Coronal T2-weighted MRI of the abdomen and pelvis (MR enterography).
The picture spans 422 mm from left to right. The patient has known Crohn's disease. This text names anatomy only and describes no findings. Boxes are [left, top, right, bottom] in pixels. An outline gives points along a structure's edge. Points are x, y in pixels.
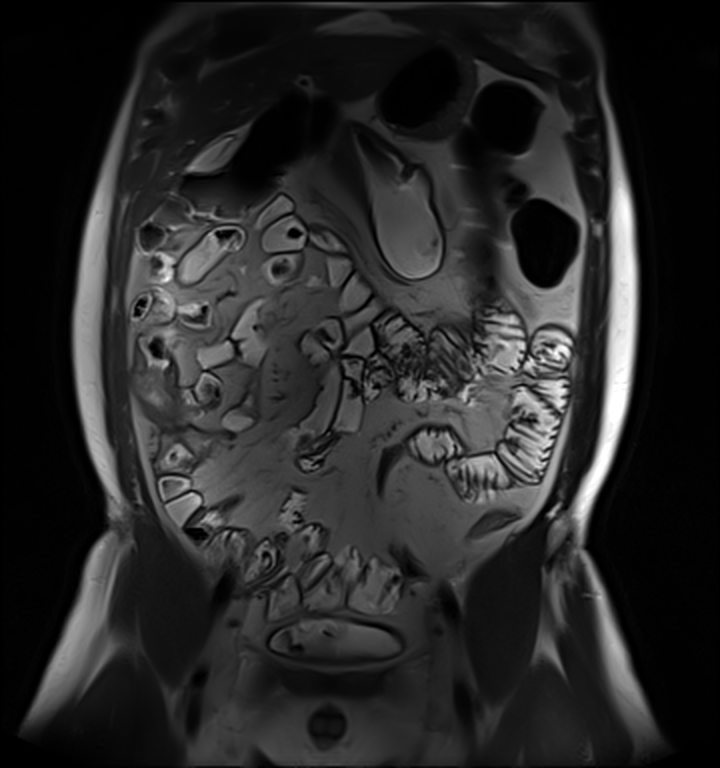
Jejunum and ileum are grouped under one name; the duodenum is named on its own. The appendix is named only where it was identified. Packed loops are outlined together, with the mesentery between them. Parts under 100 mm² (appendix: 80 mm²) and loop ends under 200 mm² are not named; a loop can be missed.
Seen on this image: the stomach, the small intestine on both sides, the ascending colon on the right side, the transverse colon on both sides, the descending colon on the left side and the sigmoid colon on the left side.
The stomach lies in 2 separate regions: outline 342,120 377,130 431,174 435,205 445,230 445,259 435,275 419,281 398,279 380,259 362,206 324,157; box [376, 44, 473, 141].
The small intestine appears in 2 parts: outline 222,222 245,226 249,230 247,245 228,255 203,281 184,289 181,295 217,304 219,319 226,328 244,302 260,296 269,302 273,319 267,330 265,377 257,390 261,396 257,421 247,431 231,437 218,431 220,412 240,403 252,369 243,363 226,365 219,372 223,380 221,405 205,418 207,427 215,434 215,447 195,472 193,483 208,506 230,496 241,496 245,504 243,517 254,540 278,531 282,502 292,490 301,490 305,494 303,517 327,528 327,547 332,552 353,546 364,556 377,556 395,564 403,580 403,597 389,615 368,617 344,609 327,615 300,613 277,623 266,621 264,602 242,585 233,569 212,561 203,549 186,539 168,519 156,495 150,467 154,426 144,415 134,387 140,324 132,317 132,304 148,287 150,250 185,248 198,234, minus the area inside outline 188,334 211,334 209,339 200,341 193,348 193,375 186,375 180,365 180,358 190,345 and outline 292,546 299,550 299,563 295,567 286,559 286,550; outline 280,194 293,200 295,213 306,224 339,232 349,242 357,269 375,293 422,330 436,324 465,326 470,319 474,290 497,284 521,314 528,332 550,322 563,324 573,332 571,403 549,469 539,483 498,491 481,505 468,503 456,495 441,467 424,465 407,453 399,456 383,483 378,483 382,452 401,444 422,424 449,424 472,454 491,450 504,433 508,394 514,384 522,381 519,375 490,375 482,379 473,390 471,403 448,397 416,405 398,399 386,389 365,406 361,427 355,433 342,435 329,448 321,471 302,473 296,467 296,454 288,451 286,434 306,417 320,382 328,375 327,369 312,367 300,355 296,340 306,328 336,313 336,292 327,287 310,289 301,281 278,291 264,279 260,271 264,252 250,222 266,202, minus the area inside outline 308,250 315,250 316,252 319,252 321,254 321,261 319,262 319,269 306,273.
Ascending colon: outline 182,178 189,180 203,196 201,199 209,204 219,223 189,233 180,231 173,243 163,249 142,247 142,228 154,221 166,196 172,195 170,192.
Transverse colon, 2 separate parts: outline 290,94 329,98 339,114 333,133 323,149 294,165 283,176 281,185 247,217 220,223 190,178 219,172 250,126 270,106; outline 500,78 525,84 541,98 545,111 533,145 509,160 501,204 505,220 501,265 491,281 482,283 462,265 460,244 468,220 452,138 482,86.
The descending colon is seen at box [506, 178, 579, 287].
Sigmoid colon, 2 separate parts: outline 396,544 409,548 423,564 429,574 427,583 418,583 409,591 402,591 404,580 390,555 390,546; outline 494,508 519,510 521,519 481,539 466,539 472,524.